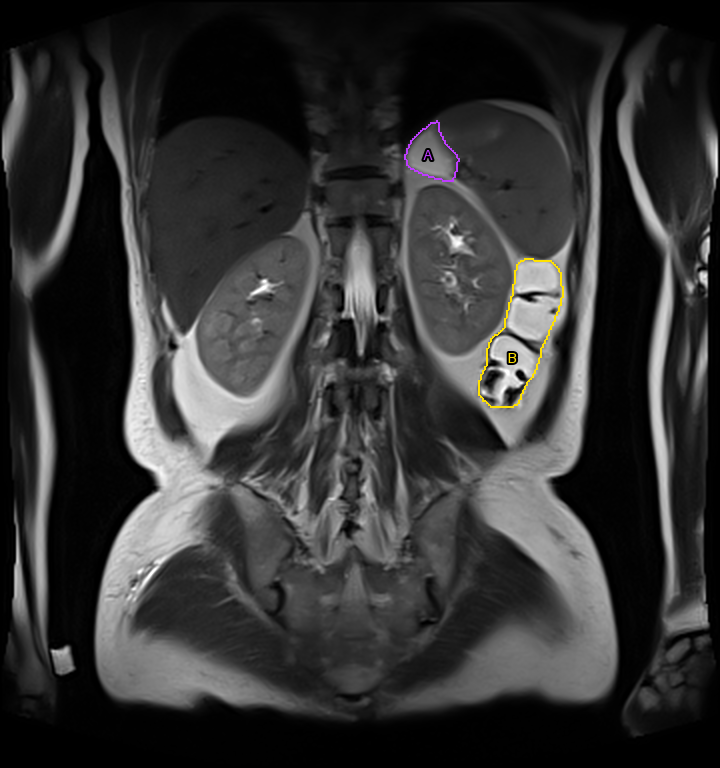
Coronal T2-weighted MRI of the abdomen and pelvis (MR enterography), with lettered outlines.
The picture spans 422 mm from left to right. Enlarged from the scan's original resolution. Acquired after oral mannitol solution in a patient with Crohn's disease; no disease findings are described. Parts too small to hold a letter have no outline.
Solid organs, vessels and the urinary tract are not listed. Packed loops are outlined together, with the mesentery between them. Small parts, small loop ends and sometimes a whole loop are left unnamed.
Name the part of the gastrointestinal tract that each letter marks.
A: stomach
B: descending colon